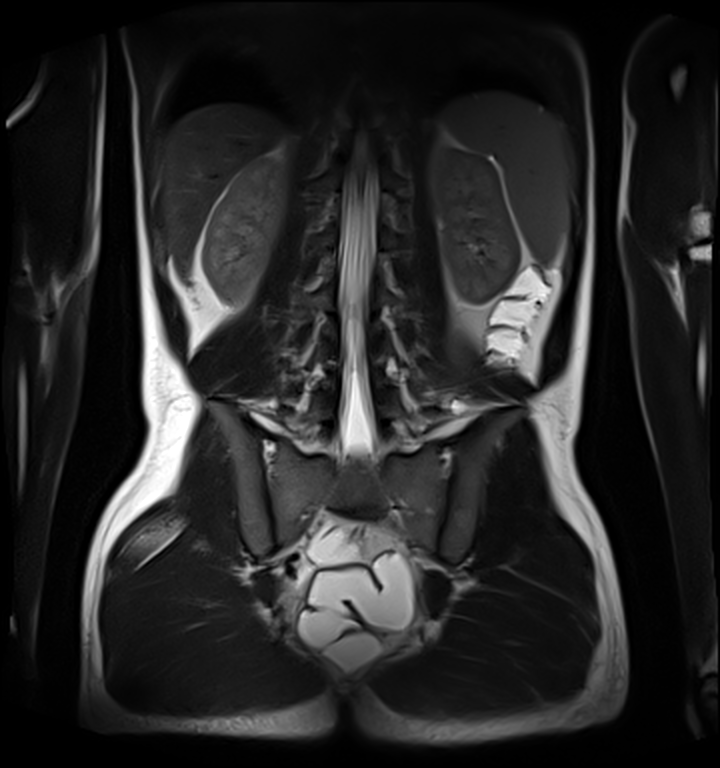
Bowel MRI (enterography), T2-weighted, coronal plane.
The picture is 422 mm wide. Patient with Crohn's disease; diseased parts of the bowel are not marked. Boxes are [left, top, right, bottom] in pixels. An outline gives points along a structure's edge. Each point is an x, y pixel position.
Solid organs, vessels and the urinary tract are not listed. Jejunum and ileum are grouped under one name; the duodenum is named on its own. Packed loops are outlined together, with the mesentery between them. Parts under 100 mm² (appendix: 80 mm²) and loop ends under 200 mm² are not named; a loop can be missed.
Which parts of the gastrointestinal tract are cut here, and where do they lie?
The descending colon occupies box [482, 264, 551, 359].
The sigmoid colon appears in 2 parts: box [304, 522, 359, 569]; box [370, 548, 419, 635].
Rectum: box [294, 562, 383, 673].